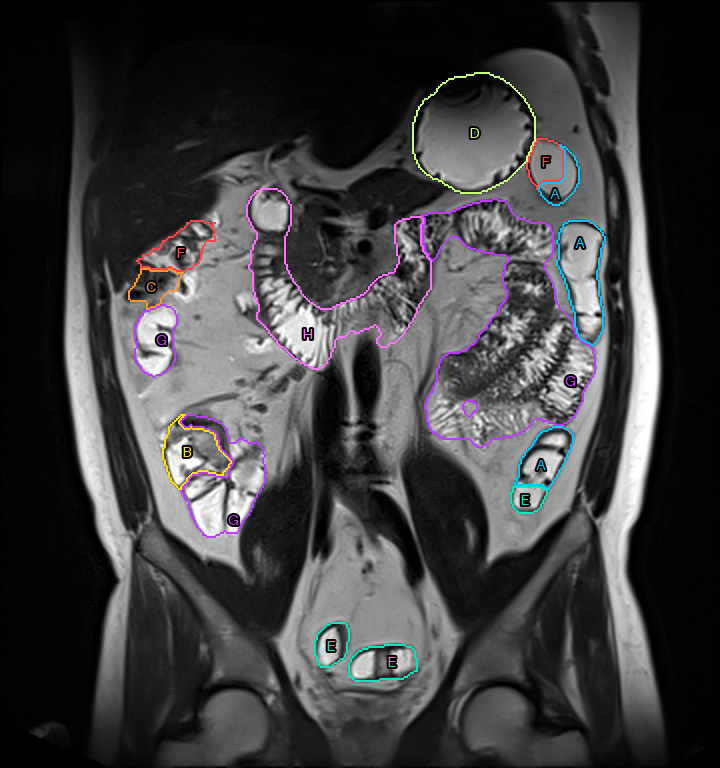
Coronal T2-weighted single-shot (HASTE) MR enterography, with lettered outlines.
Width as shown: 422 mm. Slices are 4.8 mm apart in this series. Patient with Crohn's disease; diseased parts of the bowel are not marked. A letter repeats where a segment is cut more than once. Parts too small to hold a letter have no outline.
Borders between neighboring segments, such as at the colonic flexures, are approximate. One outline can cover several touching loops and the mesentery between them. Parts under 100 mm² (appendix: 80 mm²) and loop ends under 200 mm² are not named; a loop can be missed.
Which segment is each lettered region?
A: descending colon
B: cecum
C: ascending colon
D: stomach
E: sigmoid colon
F: transverse colon
G: small intestine (jejunum and ileum)
H: duodenum